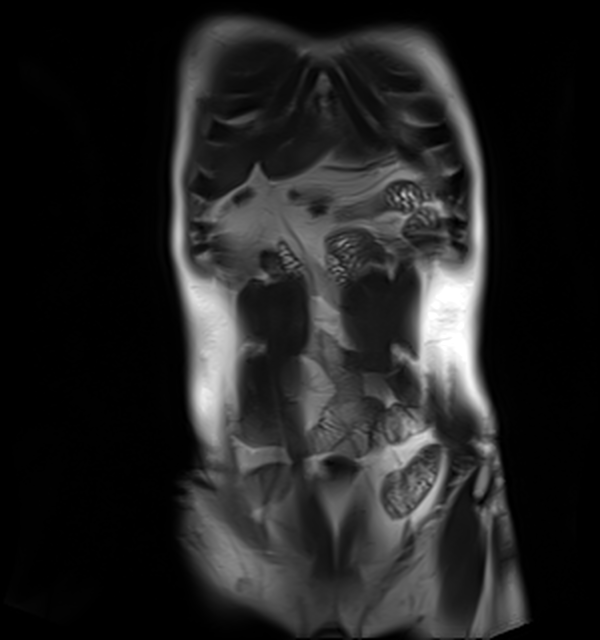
Coronal T2-weighted single-shot (HASTE) MR enterography.
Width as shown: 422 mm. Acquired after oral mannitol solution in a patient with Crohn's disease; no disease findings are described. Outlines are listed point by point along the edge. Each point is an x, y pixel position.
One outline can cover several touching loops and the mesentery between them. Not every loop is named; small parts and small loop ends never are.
The slice passes through the small intestine on both sides of the midline and the sigmoid colon on the patient's left.
The small intestine lies in 5 separate regions: outline (268, 462) (289, 462) (293, 485) (281, 499) (252, 507) (242, 495) (240, 476) (248, 468); outline (278, 238) (285, 240) (295, 257) (299, 258) (299, 277) (296, 275) (287, 279) (276, 279) (260, 267) (260, 252) (266, 248) (273, 250); outline (310, 326) (329, 334) (340, 348) (359, 350) (363, 362) (363, 393) (377, 398) (384, 410) (400, 401) (386, 381) (390, 354) (396, 360) (405, 358) (421, 384) (419, 403) (425, 406) (431, 418) (427, 429) (419, 435) (410, 435) (401, 445) (384, 443) (375, 455) (364, 453) (356, 457) (335, 451) (321, 455) (306, 453) (304, 438) (308, 430) (318, 425) (324, 404) (338, 393) (324, 368) (302, 351) (304, 332); outline (346, 226) (359, 226) (369, 230) (373, 241) (381, 244) (393, 256) (393, 267) (384, 269) (377, 265) (360, 265) (355, 268) (347, 283) (340, 285) (330, 275) (338, 258) (330, 255) (326, 249) (324, 236) (330, 230); outline (396, 178) (417, 182) (422, 188) (437, 190) (439, 194) (435, 201) (421, 204) (422, 208) (433, 206) (439, 212) (435, 223) (419, 230) (422, 234) (443, 238) (441, 247) (431, 259) (400, 231) (402, 224) (413, 213) (386, 211) (375, 219) (351, 221) (340, 221) (334, 215) (336, 210) (348, 204) (377, 196) (388, 182).
The sigmoid colon lies at outline (424, 444) (441, 446) (439, 475) (425, 499) (411, 513) (401, 519) (392, 519) (380, 503) (380, 484) (386, 474) (401, 470).